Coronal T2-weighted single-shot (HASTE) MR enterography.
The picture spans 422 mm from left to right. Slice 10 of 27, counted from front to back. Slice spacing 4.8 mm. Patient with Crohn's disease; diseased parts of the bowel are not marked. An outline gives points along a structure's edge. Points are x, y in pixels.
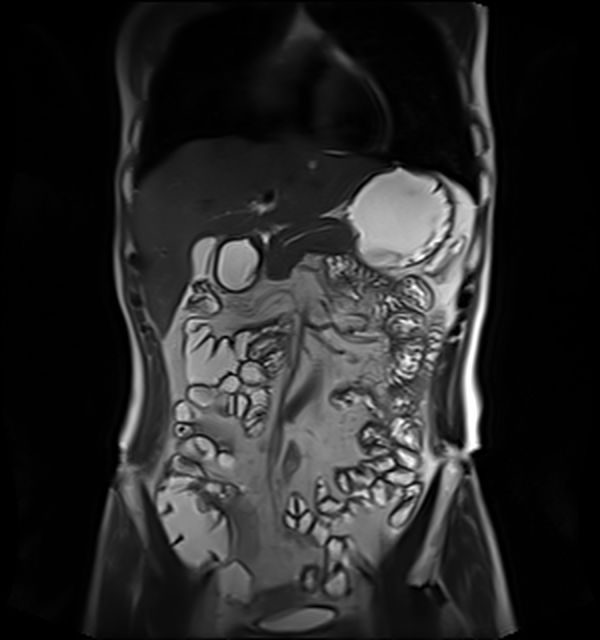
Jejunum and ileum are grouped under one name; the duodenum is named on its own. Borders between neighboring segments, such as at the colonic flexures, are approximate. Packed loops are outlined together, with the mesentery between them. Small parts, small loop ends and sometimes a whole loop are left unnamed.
Stomach, 2 separate parts: outline 240,236 257,236 261,240 263,259 259,277 251,289 243,293 228,293 212,275 214,254 220,242; outline 392,166 405,166 437,176 449,188 455,202 453,227 445,243 421,263 407,267 378,267 364,263 354,249 356,234 344,217 344,208 356,188 374,172.
Duodenum: outline 330,254 347,254 355,258 361,264 361,277 336,283 339,293 328,297 318,283 318,272 324,258.
The small bowel lies in 5 separate regions: outline 274,322 289,324 291,343 285,365 269,382 271,395 261,435 248,437 237,417 220,415 213,407 208,407 199,419 213,420 231,430 235,467 224,471 213,461 202,461 202,467 193,457 178,453 178,440 172,433 174,404 184,397 190,384 213,388 228,376 238,373 246,361 246,344 234,332 246,326; outline 204,472 212,480 231,482 239,486 241,495 255,508 259,553 253,561 240,557 232,549 234,532 230,527 228,512 221,505 202,499 192,487; outline 230,556 241,560 251,572 253,585 248,598 270,586 301,586 300,570 306,564 315,564 319,568 321,583 311,597 289,617 262,621 246,611 246,602 243,599 224,595 216,585 212,572 219,572 228,563; outline 362,266 392,278 415,274 433,290 433,307 427,312 427,317 441,322 443,345 431,385 417,412 423,422 421,465 397,503 362,509 351,519 334,519 331,539 323,547 313,543 304,545 297,537 286,537 288,528 282,523 282,516 288,496 294,492 299,494 315,514 314,488 316,480 323,478 331,495 345,500 348,496 336,487 334,472 336,468 355,466 366,457 356,441 356,434 372,419 372,414 361,401 338,409 328,401 328,396 332,390 348,386 367,386 381,392 388,377 390,352 388,338 374,315 376,292 368,287 356,299 340,289 340,286 349,286 350,280 362,277; outline 290,442 297,444 301,461 299,467 289,476 288,481 284,477 282,462.
The cecum is seen at outline 188,490 195,490 202,500 209,500 227,512 233,532 233,551 219,571 192,569 184,565 170,549 164,535 154,496 161,500.
The ascending colon lies at outline 174,454 182,458 193,458 203,468 203,475 194,479 183,491 158,499 154,495 156,482.
Transverse colon, 2 separate parts: outline 196,280 207,280 221,300 221,311 209,318 213,331 218,336 233,334 245,344 245,361 237,373 228,375 213,387 188,383 184,377 182,322 190,315 184,305 184,294 188,284; outline 458,234 465,234 465,243 459,255 445,270 443,281 436,281 431,275 426,275 422,271 422,264.
The sigmoid colon appears in 2 parts: outline 336,536 349,536 353,540 351,563 347,564 351,591 341,599 330,599 322,591 324,546; outline 416,476 423,484 423,489 413,513 401,527 390,527 386,521 388,514 404,497 406,488.